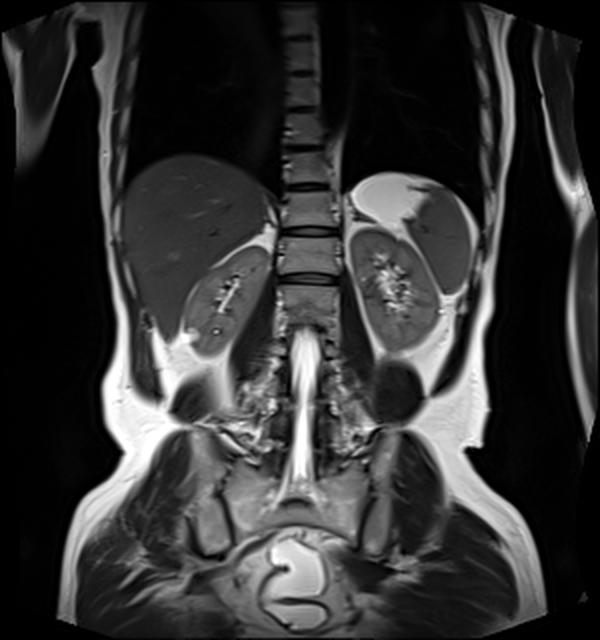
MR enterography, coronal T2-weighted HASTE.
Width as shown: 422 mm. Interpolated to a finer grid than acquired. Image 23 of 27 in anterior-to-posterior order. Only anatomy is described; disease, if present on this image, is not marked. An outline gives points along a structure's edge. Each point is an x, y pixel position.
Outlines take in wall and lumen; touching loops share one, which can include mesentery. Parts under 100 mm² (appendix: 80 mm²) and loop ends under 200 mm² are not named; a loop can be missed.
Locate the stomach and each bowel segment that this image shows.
The stomach lies at outline (386, 170) (425, 176) (433, 184) (429, 188) (429, 199) (419, 213) (408, 219) (399, 231) (384, 229) (364, 219) (354, 211) (348, 199) (350, 188) (358, 180).
The sigmoid colon lies at outline (284, 536) (295, 536) (303, 540) (313, 546) (321, 557) (286, 563) (283, 567) (272, 567) (266, 559) (266, 552) (278, 538).
The rectum occupies outline (318, 558) (327, 568) (327, 589) (317, 599) (329, 608) (331, 615) (327, 623) (313, 631) (292, 633) (258, 607) (260, 582) (272, 568).